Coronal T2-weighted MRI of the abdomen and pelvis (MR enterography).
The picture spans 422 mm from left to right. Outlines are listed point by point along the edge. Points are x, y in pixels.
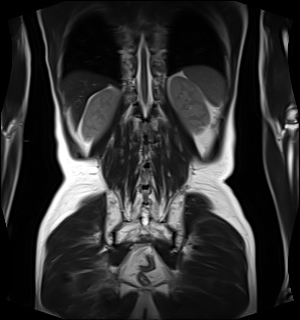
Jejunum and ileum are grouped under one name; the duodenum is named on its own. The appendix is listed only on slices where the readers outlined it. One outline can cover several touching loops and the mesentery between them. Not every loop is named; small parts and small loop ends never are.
{"rectum": "outline (148, 255) (153, 257) (156, 267) (151, 271) (143, 273) (150, 281) (150, 284) (147, 286) (143, 286) (138, 282) (137, 275) (140, 271) (139, 266) (147, 264) (145, 258)"}